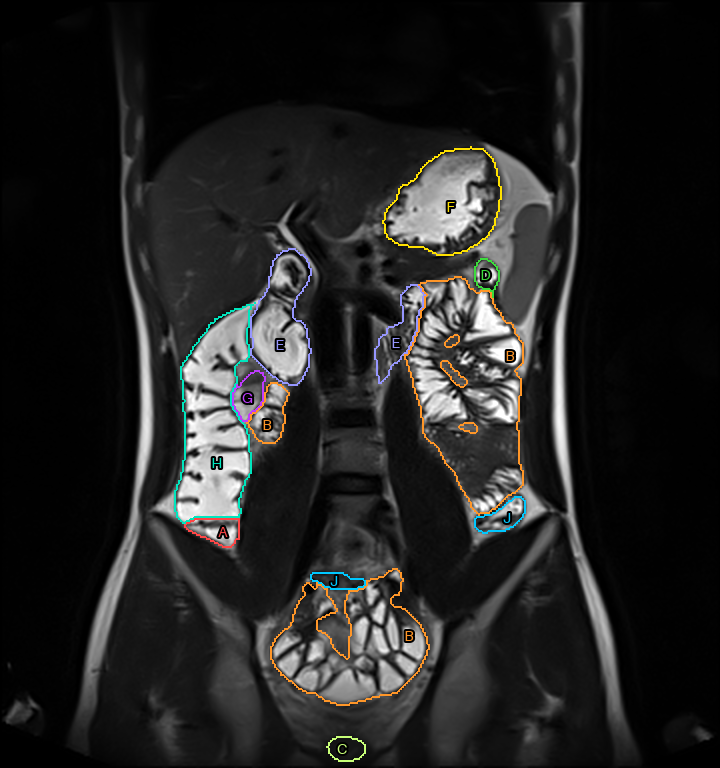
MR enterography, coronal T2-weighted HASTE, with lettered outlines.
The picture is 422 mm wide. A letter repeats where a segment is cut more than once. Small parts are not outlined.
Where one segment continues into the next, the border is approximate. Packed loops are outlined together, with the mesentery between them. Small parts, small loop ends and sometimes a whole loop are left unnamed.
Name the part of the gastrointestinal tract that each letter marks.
A: cecum
B: small intestine (jejunum and ileum)
C: rectum
D: descending colon
E: duodenum
F: stomach
G: transverse colon
H: ascending colon
J: sigmoid colon